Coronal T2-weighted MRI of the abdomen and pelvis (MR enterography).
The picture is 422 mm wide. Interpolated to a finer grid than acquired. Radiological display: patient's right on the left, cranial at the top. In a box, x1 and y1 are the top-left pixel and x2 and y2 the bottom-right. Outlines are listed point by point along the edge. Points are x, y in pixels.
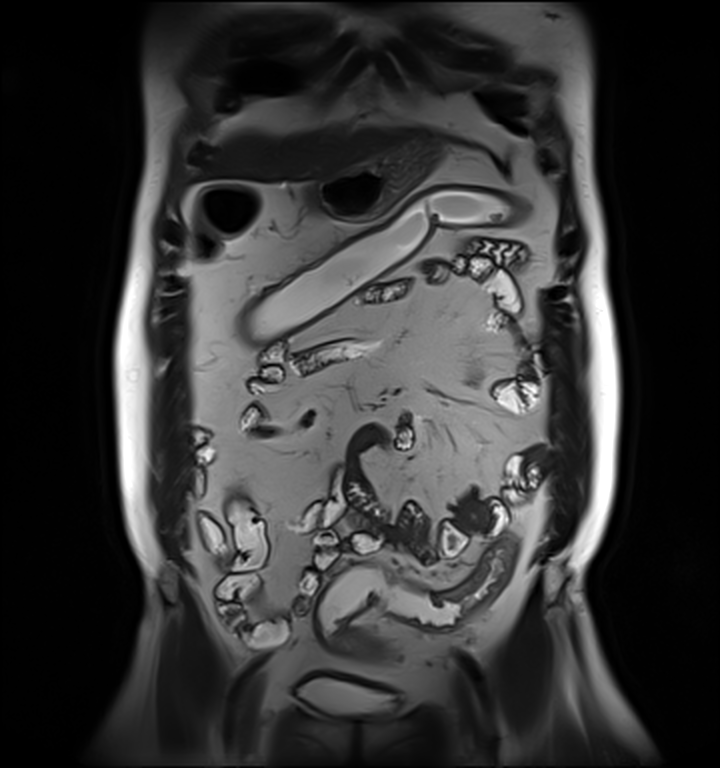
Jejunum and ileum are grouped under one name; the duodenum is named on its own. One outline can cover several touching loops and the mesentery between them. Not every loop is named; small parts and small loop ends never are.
The stomach occupies outline 430,138 441,140 441,161 381,217 340,221 310,207 306,190 314,182 352,164 417,150.
Small bowel, 6 separate parts: box x1=190 y1=424 x2=217 y2=497; outline 402,412 411,412 413,418 413,447 409,451 398,451 391,445 370,447 359,456 361,469 377,499 392,516 406,500 415,500 435,524 450,515 448,504 470,486 477,486 484,496 497,494 506,458 538,442 551,450 547,475 529,503 511,510 511,521 501,533 495,537 474,535 467,549 455,559 442,559 426,567 409,553 384,547 353,561 336,563 325,576 329,579 321,586 313,613 291,620 291,637 285,645 269,651 248,649 220,623 214,611 212,590 222,572 202,547 194,521 196,512 205,510 223,524 222,504 228,494 239,490 253,500 265,518 271,551 267,565 259,572 263,589 249,606 249,613 259,620 287,612 298,593 300,574 312,559 310,536 292,531 290,524 308,504 328,493 330,470 344,461 350,436 368,422 377,422 393,432; box x1=238 y1=400 x2=281 y2=439; outline 336,338 373,340 379,347 365,357 332,363 305,377 288,371 279,385 263,395 252,395 244,387 246,378 256,373 258,354 266,346 287,340 290,350 303,350; box x1=358 y1=276 x2=415 y2=303; outline 472,236 519,240 531,250 529,263 513,274 525,300 517,325 519,335 539,350 545,377 539,405 525,415 508,413 490,397 490,386 500,378 513,376 528,355 517,333 507,329 490,333 484,327 484,318 492,311 492,298 469,277 452,275 443,285 430,285 418,271 418,264 426,258 453,258 460,244.
Transverse colon, 2 separate parts: box x1=192 y1=182 x2=263 y2=263; outline 434,184 499,188 523,198 529,204 529,213 513,227 436,229 407,263 366,285 329,315 259,347 242,341 236,329 238,314 262,288 321,258 348,236 385,220 408,198.
The sigmoid colon occupies outline 504,532 519,536 521,551 505,589 475,619 449,631 428,633 372,605 349,625 363,628 385,646 387,657 377,663 334,655 318,641 312,625 316,600 332,576 350,564 375,562 428,592 449,590 472,573 488,544.